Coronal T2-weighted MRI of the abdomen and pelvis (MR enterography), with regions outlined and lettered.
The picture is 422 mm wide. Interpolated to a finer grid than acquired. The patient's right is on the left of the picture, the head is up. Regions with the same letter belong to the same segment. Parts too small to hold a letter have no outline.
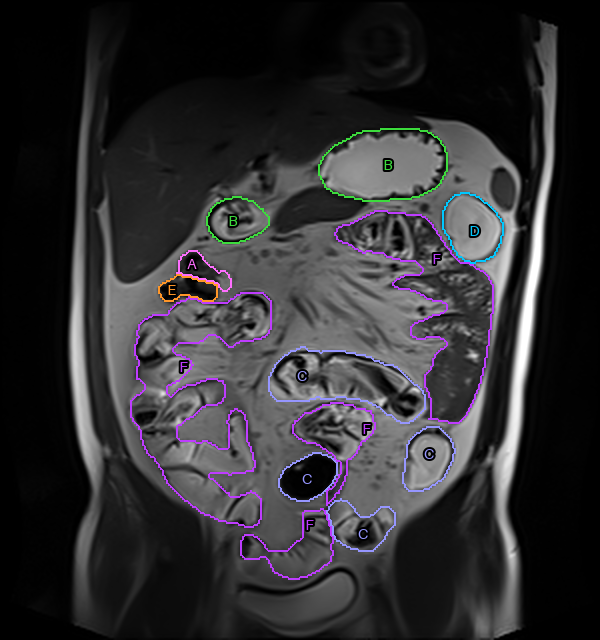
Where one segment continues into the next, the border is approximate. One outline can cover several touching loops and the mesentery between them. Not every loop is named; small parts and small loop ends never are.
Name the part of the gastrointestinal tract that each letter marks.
A: transverse colon
B: stomach
C: sigmoid colon
D: descending colon
E: ascending colon
F: small bowel